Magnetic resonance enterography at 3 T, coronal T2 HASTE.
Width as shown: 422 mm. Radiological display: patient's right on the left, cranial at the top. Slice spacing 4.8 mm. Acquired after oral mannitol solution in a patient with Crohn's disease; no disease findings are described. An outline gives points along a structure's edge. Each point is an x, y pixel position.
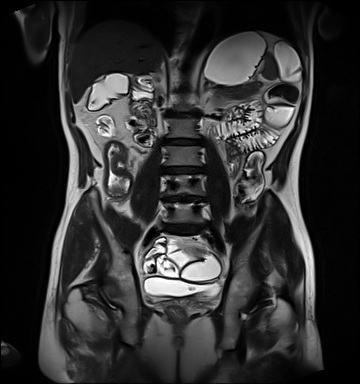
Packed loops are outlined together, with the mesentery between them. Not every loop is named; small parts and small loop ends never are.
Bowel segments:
- Stomach: outline (245, 30) (258, 32) (267, 44) (267, 49) (252, 77) (246, 83) (237, 86) (221, 85) (206, 79) (202, 71) (202, 66) (209, 51) (221, 39)
- Duodenum: outline (140, 75) (149, 75) (155, 88) (154, 97) (151, 101) (152, 107) (156, 112) (156, 129) (154, 131) (157, 134) (157, 137) (148, 146) (137, 145) (132, 140) (132, 136) (135, 133) (140, 134) (146, 128) (146, 123) (142, 118) (137, 118) (130, 113) (129, 105) (130, 89) (134, 83) (135, 77)
- Small intestine: outline (104, 114) (110, 116) (114, 121) (115, 130) (111, 137) (104, 137) (97, 132) (96, 119); outline (126, 161) (129, 166) (129, 171) (127, 173) (119, 173) (116, 170) (116, 167) (118, 165) (117, 162); outline (132, 117) (140, 119) (143, 122) (144, 129) (140, 133) (135, 132) (132, 135) (132, 132) (126, 128) (125, 122); outline (161, 236) (164, 236) (167, 240) (165, 245) (166, 257) (179, 270) (179, 277) (177, 278) (150, 275) (143, 270) (142, 263) (145, 253) (154, 241); outline (252, 99) (257, 99) (262, 104) (262, 122) (269, 127) (277, 129) (279, 137) (272, 146) (248, 153) (238, 174) (233, 178) (228, 173) (223, 143) (215, 139) (212, 128) (225, 119) (226, 111) (230, 107)
- Cecum: outline (111, 163) (116, 163) (115, 170) (119, 174) (130, 174) (131, 184) (128, 195) (124, 200) (115, 199) (105, 191) (103, 183) (104, 169) (106, 164)
- Ascending colon: outline (113, 72) (126, 74) (131, 80) (128, 94) (121, 98) (101, 92) (93, 86) (91, 86) (96, 80); outline (110, 140) (118, 141) (127, 148) (127, 157) (125, 161) (104, 163) (104, 146)
- Transverse colon: outline (91, 87) (98, 90) (101, 93) (117, 97) (119, 99) (114, 100) (109, 105) (100, 110) (89, 111) (85, 105)
- Descending colon: outline (255, 151) (262, 151) (265, 154) (265, 161) (262, 168) (264, 178) (262, 190) (252, 203) (237, 204) (234, 201) (235, 183) (242, 173) (247, 155); outline (279, 40) (291, 45) (300, 55) (301, 77) (299, 82) (295, 85) (298, 89) (298, 95) (294, 103) (294, 112) (290, 121) (282, 128) (275, 128) (263, 122) (263, 112) (266, 104) (262, 100) (262, 95) (268, 88) (281, 82) (279, 67) (273, 54) (273, 46)
- Sigmoid colon: outline (169, 239) (174, 239) (186, 249) (195, 247) (213, 253) (222, 266) (219, 277) (202, 283) (190, 283) (182, 280) (179, 275) (180, 270) (166, 255) (166, 245)
- Rectum: outline (170, 305) (177, 305) (185, 310) (186, 317) (182, 322) (174, 323) (169, 319) (165, 313) (165, 309)